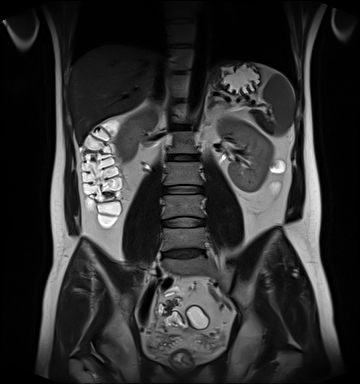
Coronal T2-weighted single-shot (HASTE) MR enterography.
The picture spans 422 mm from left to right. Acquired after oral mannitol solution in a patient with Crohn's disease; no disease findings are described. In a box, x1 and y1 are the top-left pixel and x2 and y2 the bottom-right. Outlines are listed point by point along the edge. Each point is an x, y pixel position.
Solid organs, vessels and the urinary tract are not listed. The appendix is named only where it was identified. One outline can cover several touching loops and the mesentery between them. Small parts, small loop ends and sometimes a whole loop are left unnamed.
This slice shows the stomach on the left side, the jejunum/ileum, the ascending colon on the right side, the descending colon on the left side, the sigmoid colon and the rectum.
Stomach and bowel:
- Stomach: box x1=213 y1=61 x2=261 y2=95
- Jejunum/ileum: outline 175,286 178,288 176,294 181,299 176,309 186,320 187,328 168,326 164,323 162,316 155,314 156,305 163,298 164,292
- Ascending colon: box x1=81 y1=118 x2=123 y2=228
- Descending colon: box x1=269 y1=159 x2=286 y2=174
- Sigmoid colon: box x1=185 y1=305 x2=210 y2=330
- Rectum: box x1=169 y1=348 x2=194 y2=372